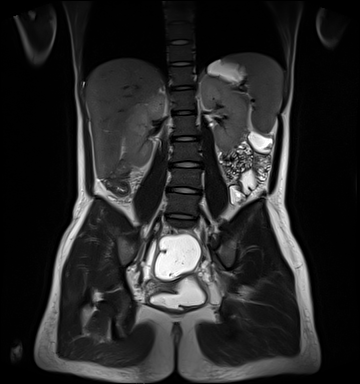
Coronal T2-weighted MRI of the abdomen and pelvis (MR enterography).
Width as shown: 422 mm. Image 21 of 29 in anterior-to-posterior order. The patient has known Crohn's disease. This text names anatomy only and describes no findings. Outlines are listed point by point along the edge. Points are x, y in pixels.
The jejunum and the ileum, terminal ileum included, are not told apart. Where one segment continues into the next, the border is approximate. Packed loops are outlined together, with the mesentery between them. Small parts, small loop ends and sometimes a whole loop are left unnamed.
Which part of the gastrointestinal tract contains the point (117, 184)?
Ascending colon.
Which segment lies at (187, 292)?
Rectum.
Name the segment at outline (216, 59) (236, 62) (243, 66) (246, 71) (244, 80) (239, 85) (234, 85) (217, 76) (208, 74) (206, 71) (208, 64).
Stomach.
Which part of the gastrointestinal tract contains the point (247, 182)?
Descending colon.
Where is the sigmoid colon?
Outline (178, 233) (189, 233) (198, 240) (202, 252) (196, 267) (191, 271) (178, 267) (169, 268) (156, 265) (153, 267) (153, 260) (158, 252) (159, 240) (165, 235).
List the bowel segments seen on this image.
This slice shows the stomach to the left of the midline, the small intestine to the left of the midline, the ascending colon to the right of the midline, the descending colon to the left of the midline, the sigmoid colon and the rectum.